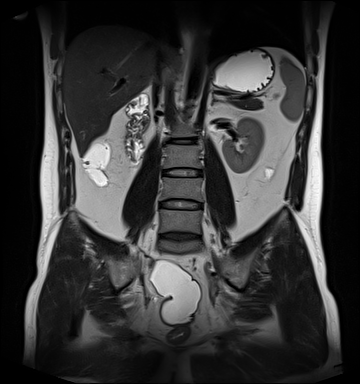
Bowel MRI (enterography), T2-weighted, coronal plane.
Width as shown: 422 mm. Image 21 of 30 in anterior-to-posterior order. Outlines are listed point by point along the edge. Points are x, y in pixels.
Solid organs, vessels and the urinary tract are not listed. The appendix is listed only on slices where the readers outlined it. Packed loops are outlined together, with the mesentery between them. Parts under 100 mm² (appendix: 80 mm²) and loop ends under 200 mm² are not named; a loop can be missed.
Seen on this image: the stomach to the left of the midline, the duodenum to the right of the midline, the ascending colon to the right of the midline, the descending colon to the left of the midline, the sigmoid colon and the rectum.
{"stomach": "outline 251,48 261,48 273,59 274,74 271,81 264,88 256,92 238,92 213,85 214,69 220,62 232,54", "duodenum": "outline 142,92 145,92 149,97 148,111 150,119 147,128 142,134 144,150 141,158 138,164 133,165 126,154 124,144 126,124 129,120 124,108 130,99", "ascending colon": "outline 96,138 107,142 111,149 110,159 104,170 108,183 103,187 97,186 90,179 82,166 80,157 80,154 84,151 89,142", "descending colon": "outline 274,163 275,163 275,172 271,179 267,181 264,178 264,169", "sigmoid colon": "outline 158,259 167,259 177,263 193,278 172,295 168,297 160,296 149,281 149,274 155,261", "rectum": "outline 192,279 195,279 200,285 201,299 194,319 189,325 189,336 181,343 173,344 166,338 166,335 173,327 162,322 159,315 160,305 164,299 183,289"}